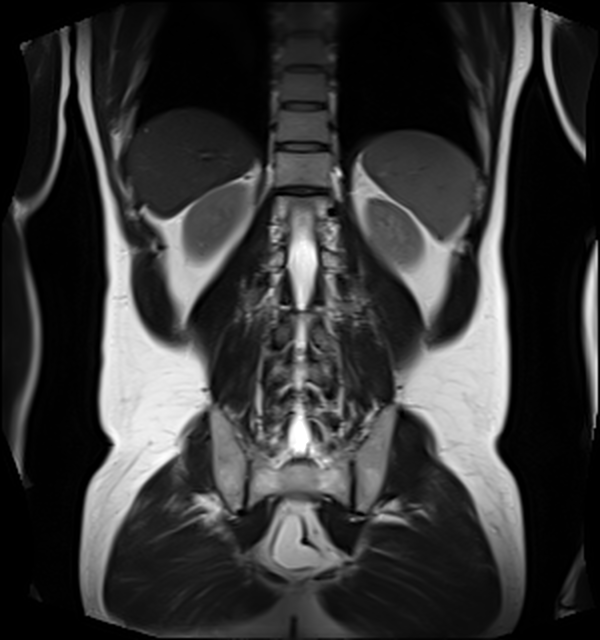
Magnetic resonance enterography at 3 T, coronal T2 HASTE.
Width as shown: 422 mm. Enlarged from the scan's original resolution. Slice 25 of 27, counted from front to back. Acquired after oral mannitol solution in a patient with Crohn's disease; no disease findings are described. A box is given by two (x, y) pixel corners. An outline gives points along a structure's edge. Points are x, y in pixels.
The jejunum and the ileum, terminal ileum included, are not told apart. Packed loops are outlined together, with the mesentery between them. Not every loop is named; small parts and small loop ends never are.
The rectum occupies box (270, 512)-(321, 571).